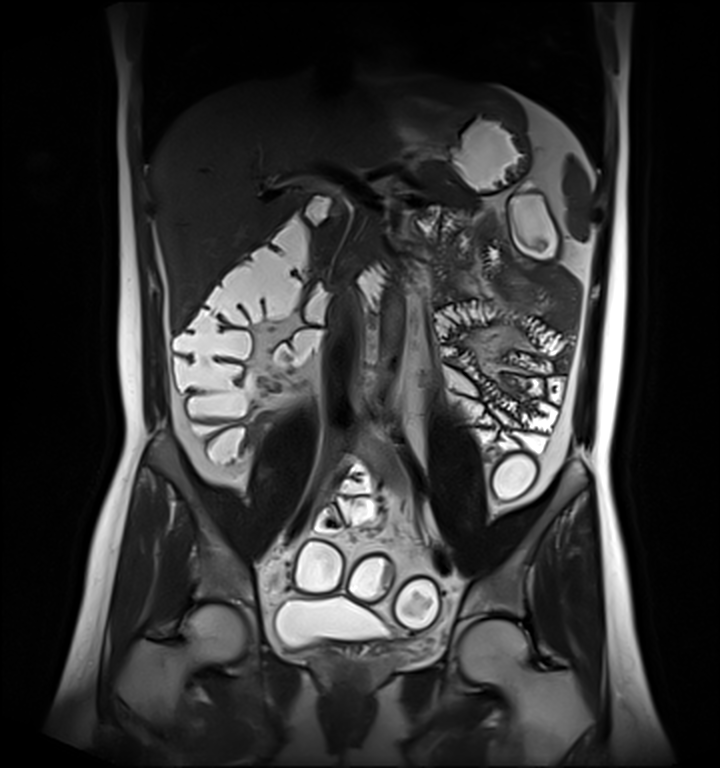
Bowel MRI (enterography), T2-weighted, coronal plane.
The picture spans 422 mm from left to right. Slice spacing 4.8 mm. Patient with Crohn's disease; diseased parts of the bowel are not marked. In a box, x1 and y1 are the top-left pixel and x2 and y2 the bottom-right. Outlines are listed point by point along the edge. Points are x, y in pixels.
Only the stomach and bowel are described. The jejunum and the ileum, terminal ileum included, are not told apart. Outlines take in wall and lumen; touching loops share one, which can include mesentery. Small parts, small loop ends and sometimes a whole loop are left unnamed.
The slice passes through the stomach on the patient's left, the duodenum on both sides of the midline, the small intestine on both sides of the midline, the cecum on the patient's right, the ascending colon on the patient's right, the transverse colon on the patient's right, the descending colon on the patient's left, the sigmoid colon on both sides of the midline and the rectum.
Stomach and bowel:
- Stomach: box x1=446 y1=100 x2=533 y2=195
- Duodenum: box x1=298 y1=276 x2=335 y2=329; box x1=302 y1=192 x2=335 y2=229; outline 376,258 390,262 411,258 411,265 405,275 391,282 381,309 375,315 366,315 352,287 352,278 362,266; box x1=408 y1=204 x2=443 y2=251
- Small intestine: box x1=270 y1=326 x2=323 y2=377; box x1=312 y1=460 x2=383 y2=535; outline 462,214 469,214 472,222 484,214 493,214 514,254 536,264 561,264 583,288 575,353 561,415 541,455 525,449 488,455 472,435 462,412 444,395 436,346 428,327 430,280 426,258 446,230 455,230 462,223, not counting the area inside outline 496,326 513,328 525,345 504,347 495,360 497,369 490,375 480,367 476,352 468,345 468,338 476,330
- Cecum: box x1=204 y1=424 x2=249 y2=467
- Ascending colon: outline 262,244 285,254 295,279 301,282 301,293 289,313 272,315 251,328 255,338 255,351 247,364 247,383 253,392 251,413 241,423 230,423 202,439 192,433 182,398 174,389 170,338 188,323 222,276
- Transverse colon: outline 298,208 303,210 311,226 313,263 309,268 311,275 305,281 296,279 286,254 268,243 276,226
- Descending colon: box x1=490 y1=450 x2=539 y2=503; box x1=504 y1=180 x2=563 y2=263
- Sigmoid colon: box x1=288 y1=538 x2=395 y2=605; box x1=390 y1=574 x2=443 y2=631
- Rectum: box x1=334 y1=666 x2=367 y2=697